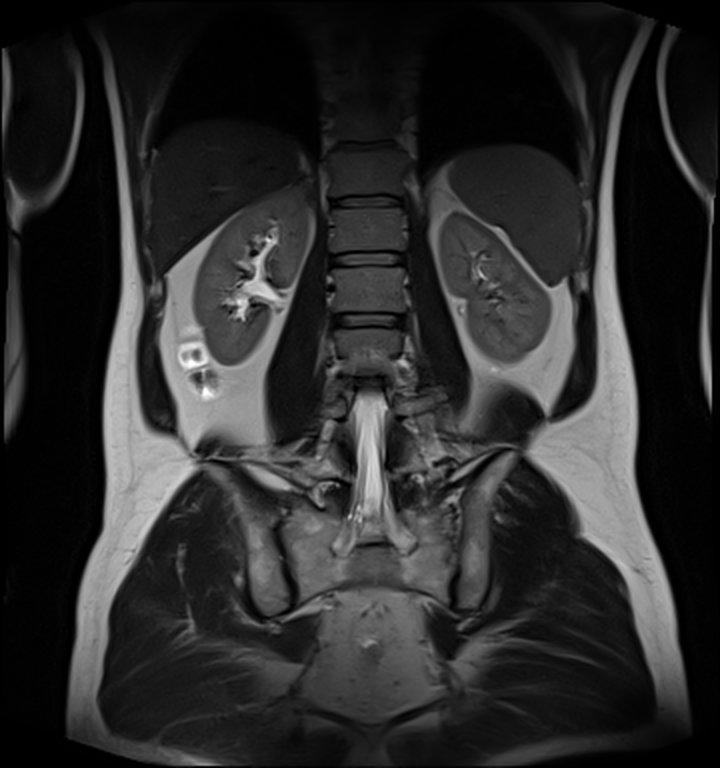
Coronal T2-weighted MRI of the abdomen and pelvis (MR enterography).
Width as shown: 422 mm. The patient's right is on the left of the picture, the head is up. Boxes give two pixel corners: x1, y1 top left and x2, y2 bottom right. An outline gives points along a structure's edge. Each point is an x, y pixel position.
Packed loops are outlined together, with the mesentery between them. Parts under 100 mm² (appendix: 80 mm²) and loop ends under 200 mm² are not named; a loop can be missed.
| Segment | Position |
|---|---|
| ascending colon | outline 186,332 195,334 205,344 211,358 211,369 219,380 219,391 209,401 204,401 194,391 188,374 176,361 178,342 |